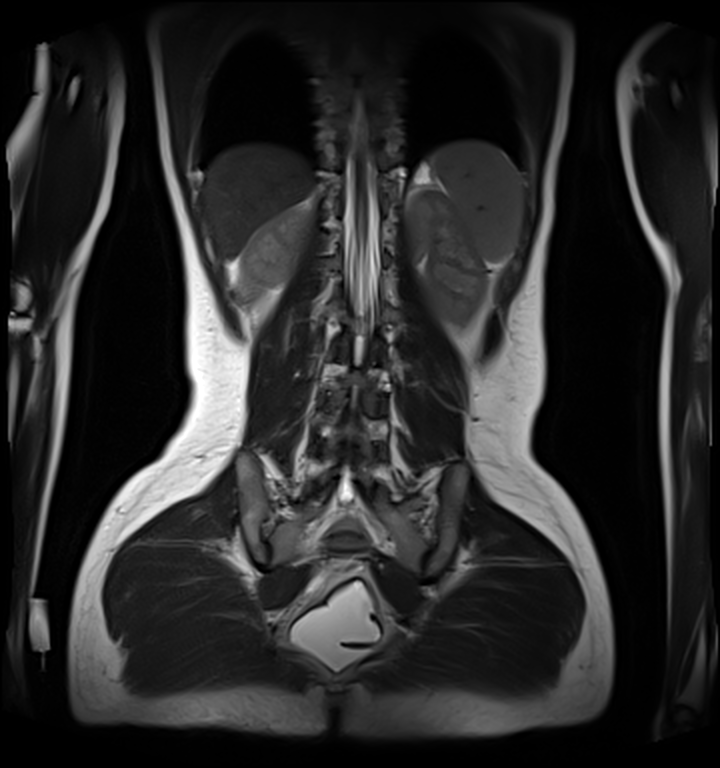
Bowel MRI (enterography), T2-weighted, coronal plane.
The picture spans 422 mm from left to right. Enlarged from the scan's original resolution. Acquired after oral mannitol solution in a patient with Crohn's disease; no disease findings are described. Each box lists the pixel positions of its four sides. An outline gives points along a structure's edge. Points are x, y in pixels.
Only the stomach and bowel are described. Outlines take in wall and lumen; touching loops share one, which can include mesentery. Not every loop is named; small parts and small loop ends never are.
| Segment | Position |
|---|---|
| rectum | box left=286, top=576, right=385, bottom=673 |